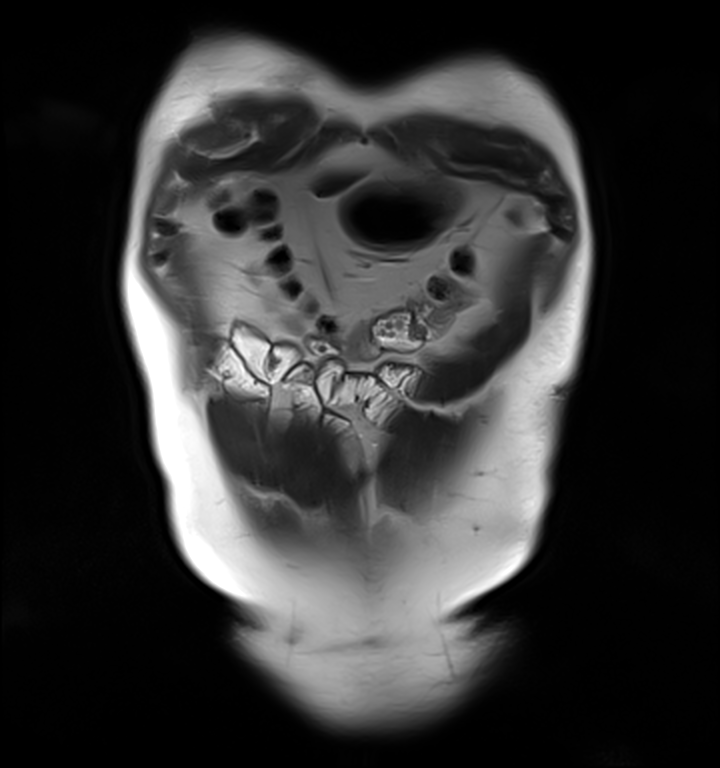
Coronal T2-weighted single-shot (HASTE) MR enterography.
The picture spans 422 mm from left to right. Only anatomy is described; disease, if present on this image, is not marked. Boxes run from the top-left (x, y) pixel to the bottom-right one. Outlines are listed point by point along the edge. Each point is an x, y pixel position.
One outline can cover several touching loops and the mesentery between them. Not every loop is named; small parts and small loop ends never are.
{"stomach": "box (338, 180) to (463, 251)", "jejunum/ileum": "outline 234,320 255,326 274,342 291,340 305,346 308,362 337,356 346,368 357,366 362,370 371,370 380,361 378,358 415,364 427,374 427,397 423,401 406,399 393,431 364,419 359,405 346,407 343,415 349,418 351,429 332,435 315,421 296,415 288,392 279,385 273,388 267,405 224,393 206,377 204,368 216,340", "transverse colon": "outline 258,186 273,190 279,198 277,223 283,230 279,241 289,246 293,258 291,275 303,286 303,295 297,301 284,299 278,280 262,271 262,260 270,244 260,241 255,227 239,237 224,237 212,225 210,198 216,192 231,190 231,199 237,204; outline 460,244 467,244 475,252 477,271 471,279 459,280 465,290 459,311 449,318 439,335 415,352 415,357 378,357 371,365 346,367 337,355 316,357 304,341 304,334 290,327 292,320 299,320 304,326 321,328 316,323 318,318 331,316 342,330 369,328 390,308 405,308 425,300 426,280 432,274 448,271 448,254"}